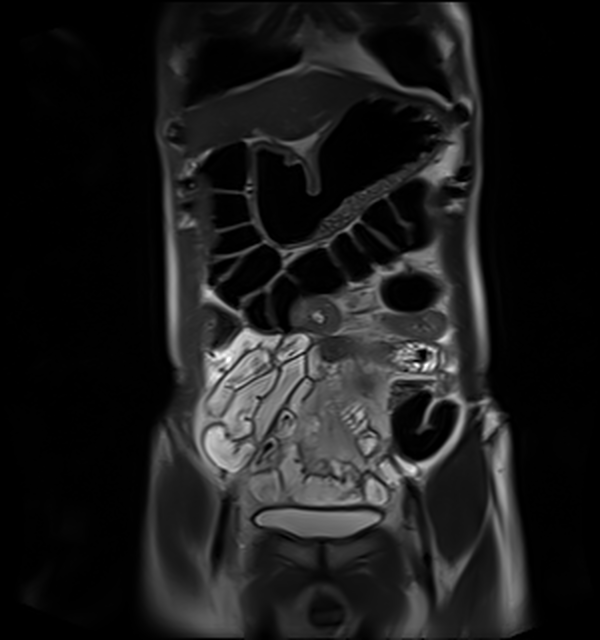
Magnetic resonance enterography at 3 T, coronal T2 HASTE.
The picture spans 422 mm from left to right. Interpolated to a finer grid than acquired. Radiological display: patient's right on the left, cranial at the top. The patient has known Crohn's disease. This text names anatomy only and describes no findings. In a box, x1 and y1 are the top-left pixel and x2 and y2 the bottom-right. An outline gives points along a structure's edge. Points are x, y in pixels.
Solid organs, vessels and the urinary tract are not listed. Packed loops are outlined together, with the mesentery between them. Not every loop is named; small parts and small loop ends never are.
Seen on this image: the stomach on both sides of the midline, the small intestine on both sides of the midline, the transverse colon on both sides of the midline and the sigmoid colon on the patient's left.
{"stomach": "outline 362,100 389,100 398,106 433,116 441,124 443,143 411,179 362,207 337,233 305,247 282,249 274,245 254,217 256,196 252,191 252,174 248,171 250,148 256,144 285,146 309,164 310,150 320,139 320,134", "small intestine": "outline 318,300 333,300 343,314 343,327 336,329 332,336 349,334 356,340 376,344 399,344 410,339 378,323 374,319 376,312 443,312 447,316 447,335 437,345 449,356 449,363 443,369 457,376 455,391 447,395 420,393 400,403 391,415 386,415 384,402 388,386 396,378 429,380 436,374 410,375 369,359 340,359 331,362 341,364 339,371 320,379 297,412 295,439 308,462 316,458 351,462 358,459 358,450 352,432 340,419 340,410 350,404 365,406 371,427 379,432 389,451 413,466 419,474 419,479 411,475 400,477 383,507 264,505 248,491 250,472 247,469 233,475 222,473 206,457 200,445 202,430 216,421 204,407 208,392 202,379 200,308 206,302 215,302 242,324 260,332 299,330 317,342 324,336 306,331 304,322 308,308", "transverse colon": "outline 232,142 243,142 249,148 243,187 251,204 251,215 269,241 283,250 286,260 291,260 310,244 325,242 322,238 345,228 362,208 414,176 427,178 433,186 431,213 437,224 435,239 421,251 404,253 391,269 378,267 363,283 346,285 339,293 325,299 314,299 307,308 303,327 291,331 260,331 248,325 237,311 224,305 208,283 208,234 204,223 208,190 198,177 198,164 210,150", "sigmoid colon": "box x1=378 y1=268 x2=443 y2=313; box x1=386 y1=394 x2=461 y2=467"}